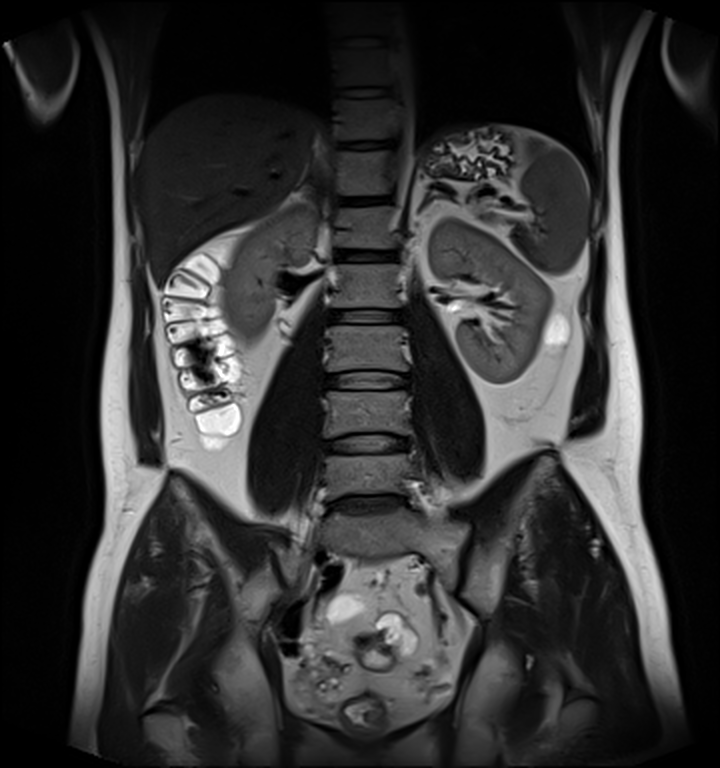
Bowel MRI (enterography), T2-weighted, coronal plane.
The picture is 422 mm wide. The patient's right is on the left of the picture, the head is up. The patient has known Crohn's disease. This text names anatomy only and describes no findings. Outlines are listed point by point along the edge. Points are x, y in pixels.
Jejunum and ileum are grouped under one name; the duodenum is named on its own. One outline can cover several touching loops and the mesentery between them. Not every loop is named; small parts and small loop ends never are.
Seen on this image: the stomach on the patient's left, the small intestine, the ascending colon on the patient's right, the descending colon on the patient's left, the sigmoid colon and the rectum.
The stomach is seen at outline (478, 124) (495, 126) (513, 140) (515, 165) (505, 183) (484, 185) (443, 175) (436, 177) (424, 169) (428, 144) (448, 132).
The small intestine lies at outline (336, 596) (357, 600) (359, 611) (345, 621) (330, 623) (324, 619) (324, 608).
The ascending colon occupies outline (202, 248) (221, 248) (227, 254) (227, 265) (207, 301) (217, 308) (243, 364) (243, 373) (231, 388) (243, 421) (221, 449) (206, 449) (202, 445) (194, 416) (186, 409) (186, 398) (178, 387) (178, 372) (170, 359) (160, 307) (172, 274) (190, 254).
The descending colon occupies outline (554, 314) (563, 314) (571, 324) (571, 337) (567, 345) (559, 349) (542, 343) (542, 330).
Sigmoid colon: outline (386, 610) (403, 614) (417, 630) (419, 647) (413, 655) (396, 659) (374, 635) (374, 622).
Rectum, 2 separate parts: outline (364, 690) (379, 694) (387, 706) (387, 727) (375, 735) (352, 733) (338, 719) (340, 704); outline (360, 634) (373, 634) (395, 656) (397, 663) (393, 669) (376, 673) (360, 667) (354, 657) (354, 638).